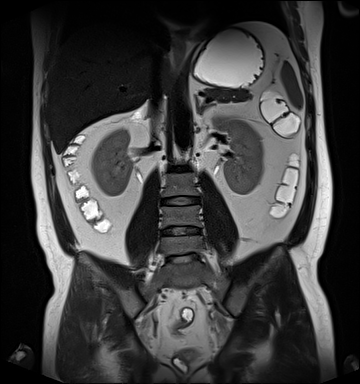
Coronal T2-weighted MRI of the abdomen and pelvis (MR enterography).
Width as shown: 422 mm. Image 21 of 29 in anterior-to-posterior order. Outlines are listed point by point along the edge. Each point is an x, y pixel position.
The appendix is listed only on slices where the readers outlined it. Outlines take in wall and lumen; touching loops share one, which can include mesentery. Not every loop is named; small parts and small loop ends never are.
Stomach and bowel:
- Stomach: outline 232,26 240,27 250,32 260,42 264,50 265,60 262,74 255,82 244,88 223,88 199,82 191,73 193,61 211,37 220,30
- Duodenum: outline 140,107 145,109 146,116 139,122 134,122 131,120 131,114
- Ascending colon: outline 79,134 84,134 85,138 78,148 73,167 79,175 79,182 84,184 88,188 90,195 97,200 104,215 111,222 111,227 105,233 100,233 94,230 84,219 78,205 74,200 73,193 75,188 66,177 67,171 61,162 62,153 69,143
- Descending colon: outline 265,89 279,92 286,101 289,109 300,117 299,130 293,137 283,138 279,136 261,116 259,97; outline 292,152 296,152 300,156 300,175 297,192 286,216 281,219 275,219 270,216 269,209 274,201 275,191 281,181 288,155
- Sigmoid colon: outline 185,306 192,308 194,317 189,325 183,327 179,312 181,308
- Rectum: outline 177,321 182,323 182,327 178,329 181,335 179,337 173,337 171,335 171,326; outline 185,348 192,348 196,350 198,354 190,361 189,371 183,375 173,366 171,358 181,349